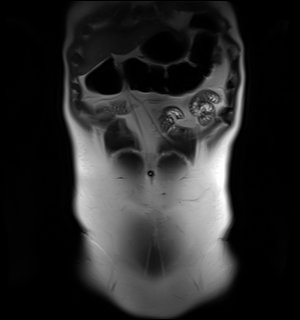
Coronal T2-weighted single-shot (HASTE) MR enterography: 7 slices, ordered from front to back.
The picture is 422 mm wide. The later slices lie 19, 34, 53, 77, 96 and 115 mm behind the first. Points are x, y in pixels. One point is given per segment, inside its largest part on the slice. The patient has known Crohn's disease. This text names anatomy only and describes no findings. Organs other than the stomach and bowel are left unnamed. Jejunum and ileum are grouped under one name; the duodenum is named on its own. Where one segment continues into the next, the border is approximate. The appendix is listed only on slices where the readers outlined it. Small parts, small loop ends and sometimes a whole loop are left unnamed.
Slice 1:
Stomach (164, 44), small intestine (jejunum and ileum) (206, 106), transverse colon (183, 78).
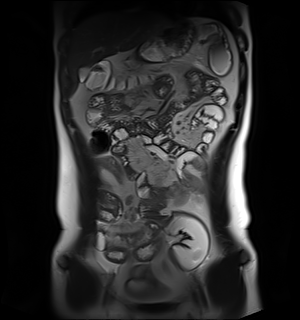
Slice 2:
Stomach (172, 41), small intestine (jejunum and ileum) (219, 116), transverse colon (100, 77), descending colon (220, 59), sigmoid colon (187, 254).
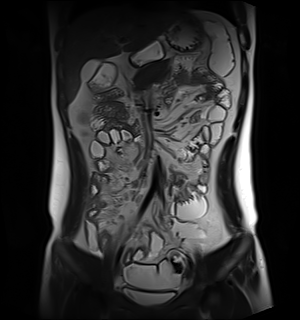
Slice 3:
Stomach (187, 35), duodenum (168, 88), small intestine (jejunum and ileum) (195, 202), transverse colon (106, 75), descending colon (221, 60), sigmoid colon (163, 278).
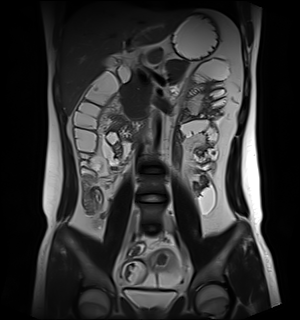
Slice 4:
Stomach (197, 36), duodenum (124, 72), small intestine (jejunum and ileum) (204, 193), cecum (90, 206), ascending colon (85, 121), transverse colon (107, 81), descending colon (211, 70), sigmoid colon (135, 271).
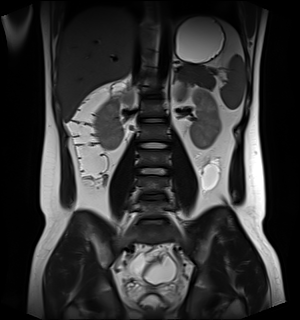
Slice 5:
Stomach (200, 39), duodenum (118, 88), small intestine (jejunum and ileum) (206, 187), appendix (105, 177), cecum (99, 181), ascending colon (91, 157), transverse colon (105, 88), sigmoid colon (137, 265), rectum (159, 272).
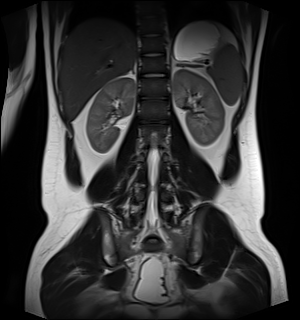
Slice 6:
Stomach (193, 42), rectum (150, 289).
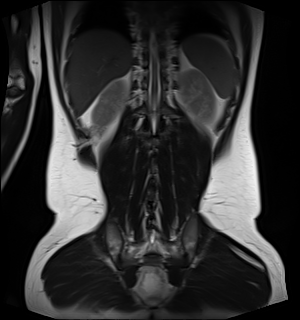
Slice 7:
Rectum (153, 287).
Summary: stomach on slices 1, 2, 3, 4, 5 and 6; duodenum on slices 3, 4 and 5; small intestine (jejunum and ileum) on slices 1, 2, 3, 4 and 5; appendix on slice 5; cecum on slices 4 and 5; ascending colon on slices 4 and 5; transverse colon on slices 1, 2, 3, 4 and 5; descending colon on slices 2, 3 and 4; sigmoid colon on slices 2, 3, 4 and 5; rectum on slices 5, 6 and 7.